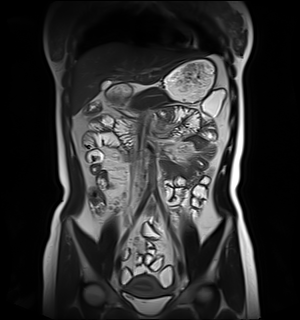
MR enterography, coronal T2-weighted HASTE.
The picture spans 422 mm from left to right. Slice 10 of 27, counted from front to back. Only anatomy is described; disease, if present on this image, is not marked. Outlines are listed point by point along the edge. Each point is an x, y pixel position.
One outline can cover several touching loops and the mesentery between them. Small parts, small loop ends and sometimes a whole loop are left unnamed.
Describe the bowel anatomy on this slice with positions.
Stomach: outline (196, 58) (209, 58) (215, 63) (217, 75) (212, 89) (204, 98) (195, 103) (173, 101) (161, 85) (163, 77) (180, 63).
The duodenum lies in 2 separate regions: outline (121, 81) (132, 84) (132, 94) (129, 100) (123, 105) (112, 104) (105, 97) (104, 91) (109, 85); outline (156, 114) (159, 115) (161, 117) (162, 116) (165, 117) (166, 119) (165, 127) (158, 128) (155, 126) (153, 117).
Small intestine (jejunum and ileum), 4 separate parts: outline (104, 113) (109, 114) (114, 118) (119, 118) (122, 113) (132, 116) (134, 119) (131, 132) (134, 137) (134, 143) (132, 149) (127, 153) (121, 152) (117, 148) (108, 147) (105, 145) (100, 148) (104, 154) (101, 167) (107, 172) (109, 183) (109, 187) (101, 191) (97, 186) (95, 176) (90, 172) (90, 164) (85, 160) (85, 153) (87, 150) (82, 145) (82, 136) (88, 130) (90, 120); outline (145, 238) (153, 241) (152, 242) (155, 246) (157, 253) (156, 258) (151, 260) (148, 264) (148, 268) (150, 271) (134, 276) (125, 285) (120, 284) (119, 276) (122, 268) (126, 266) (130, 269) (132, 269) (135, 266) (137, 253) (144, 254) (146, 252); outline (125, 248) (129, 248) (130, 254) (126, 260) (122, 260) (122, 255); outline (171, 105) (183, 105) (190, 108) (195, 108) (204, 116) (212, 118) (215, 122) (218, 135) (217, 139) (213, 143) (216, 146) (216, 153) (214, 157) (208, 162) (208, 167) (203, 172) (198, 181) (190, 189) (189, 207) (179, 216) (179, 219) (176, 221) (171, 219) (168, 207) (165, 202) (165, 190) (163, 186) (163, 180) (165, 178) (160, 163) (163, 158) (166, 157) (178, 165) (186, 165) (189, 159) (198, 152) (190, 141) (184, 141) (182, 136) (172, 136) (171, 131) (175, 125) (169, 123) (165, 116) (161, 116) (157, 113) (159, 110).
Cecum: outline (99, 205) (101, 206) (105, 205) (105, 208) (103, 212) (99, 216) (96, 215) (94, 213) (92, 213) (91, 208) (89, 206) (93, 207).
The ascending colon lies at outline (91, 186) (97, 187) (103, 194) (105, 198) (105, 203) (103, 205) (99, 204) (91, 206) (89, 204) (88, 189).
The transverse colon lies in 2 separate regions: outline (97, 99) (101, 101) (101, 110) (96, 114) (84, 113) (84, 108) (90, 102); outline (220, 87) (226, 90) (226, 98) (221, 110) (213, 118) (204, 115) (200, 108) (201, 101) (213, 89).
Descending colon: outline (211, 166) (215, 168) (215, 171) (209, 184) (208, 201) (204, 206) (199, 217) (192, 218) (189, 212) (191, 189) (203, 175) (207, 174) (208, 169).
The sigmoid colon lies in 2 separate regions: outline (144, 221) (147, 221) (154, 226) (160, 233) (161, 238) (153, 240) (147, 237) (142, 237) (140, 235) (140, 227); outline (159, 254) (164, 255) (164, 267) (170, 264) (173, 266) (174, 269) (174, 282) (167, 288) (163, 288) (160, 285) (158, 281) (159, 272) (153, 272) (149, 268) (149, 264) (156, 259).